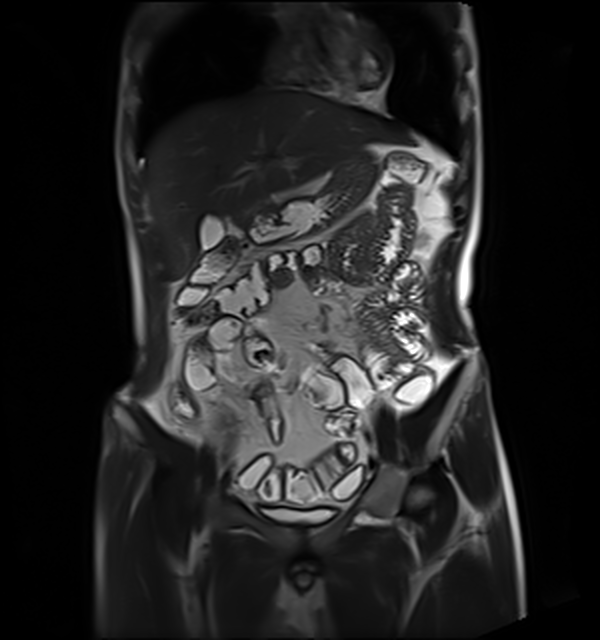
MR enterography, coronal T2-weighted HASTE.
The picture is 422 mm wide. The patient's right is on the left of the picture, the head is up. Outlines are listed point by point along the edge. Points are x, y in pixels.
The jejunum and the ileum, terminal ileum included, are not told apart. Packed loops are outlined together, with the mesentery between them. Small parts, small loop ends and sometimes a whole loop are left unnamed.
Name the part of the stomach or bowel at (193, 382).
Small intestine.
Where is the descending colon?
Outline 422,366 429,366 435,372 431,393 417,405 392,405 390,402 396,386.
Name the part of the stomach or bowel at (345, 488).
Sigmoid colon.
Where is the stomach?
Outline 350,162 373,164 379,170 369,195 359,205 340,215 325,229 299,239 254,245 246,237 244,226 256,212 266,206 279,206 292,196 317,194 338,168.
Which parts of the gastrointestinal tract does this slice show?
The slice passes through the stomach on both sides, the small intestine on both sides, the transverse colon on both sides, the descending colon on the left side and the sigmoid colon on the left side.